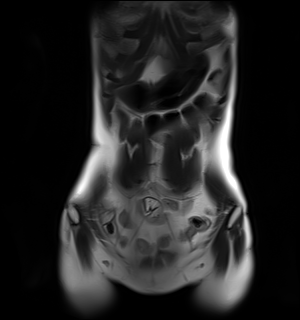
Magnetic resonance enterography at 3 T, coronal T2 HASTE: 5 slices, ordered from front to back.
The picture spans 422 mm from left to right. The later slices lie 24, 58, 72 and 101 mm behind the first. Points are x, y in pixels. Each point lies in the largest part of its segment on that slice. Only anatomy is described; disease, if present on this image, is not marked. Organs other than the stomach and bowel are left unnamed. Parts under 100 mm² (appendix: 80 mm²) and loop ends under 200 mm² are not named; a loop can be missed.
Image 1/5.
Stomach (175, 89), small bowel (154, 204), cecum (108, 218), transverse colon (192, 113), sigmoid colon (196, 224).
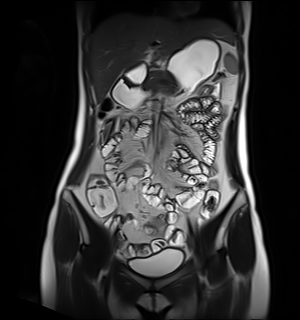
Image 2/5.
Stomach (191, 66), duodenum (138, 74), small bowel (189, 205), cecum (111, 221), ascending colon (101, 196), transverse colon (110, 125), descending colon (217, 91), sigmoid colon (212, 199).
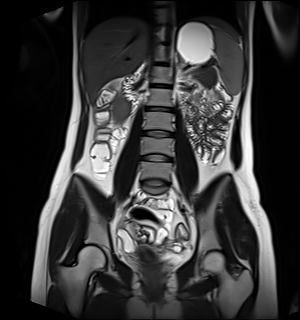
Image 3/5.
Stomach (195, 43), duodenum (127, 85), small bowel (205, 158), ascending colon (100, 154), descending colon (219, 90), sigmoid colon (139, 213).
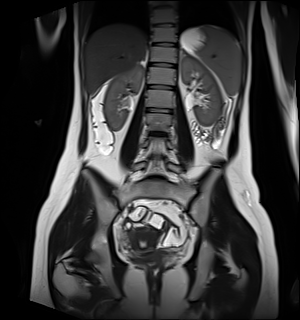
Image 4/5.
Stomach (191, 40), small bowel (198, 140), ascending colon (104, 139), descending colon (219, 130), sigmoid colon (175, 237), rectum (155, 270).
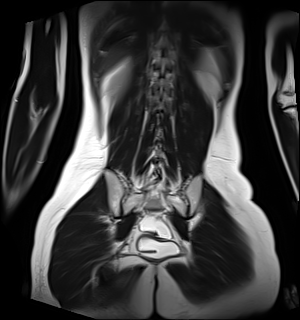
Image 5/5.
Sigmoid colon (149, 223), rectum (156, 246).
In order along the tract: stomach on images 1, 2, 3 and 4; duodenum on images 2 and 3; small bowel on images 1, 2, 3 and 4; cecum on images 1 and 2; ascending colon on images 2, 3 and 4; transverse colon on images 1 and 2; descending colon on images 2, 3 and 4; sigmoid colon on images 1, 2, 3, 4 and 5; rectum on images 4 and 5.